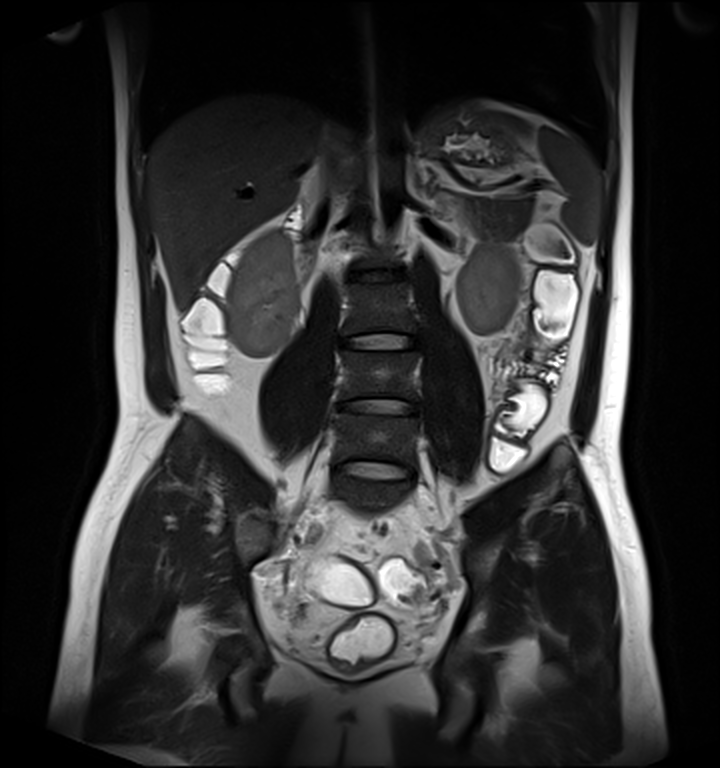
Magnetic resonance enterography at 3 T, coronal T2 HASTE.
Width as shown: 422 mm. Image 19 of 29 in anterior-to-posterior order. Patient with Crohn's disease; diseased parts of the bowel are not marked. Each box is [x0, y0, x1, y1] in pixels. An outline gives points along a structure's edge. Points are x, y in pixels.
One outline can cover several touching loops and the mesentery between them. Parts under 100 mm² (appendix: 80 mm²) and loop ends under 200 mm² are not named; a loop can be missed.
Seen on this image: the stomach to the left of the midline, the duodenum to the right of the midline, the jejunum/ileum to the left of the midline, the ascending colon to the right of the midline, the descending colon to the left of the midline, the sigmoid colon and the rectum.
The stomach lies at box [438, 110, 513, 169].
Duodenum: box [282, 202, 305, 241].
The jejunum/ileum lies at outline 520,340 517,355 526,360 567,346 567,363 557,389 552,391 541,379 527,375 518,375 507,385 500,385 492,379 488,358 498,348 515,346.
The ascending colon is seen at outline 234,250 239,252 239,259 225,296 227,331 233,344 229,360 231,385 223,393 208,395 192,379 178,320 198,295 210,270.
The descending colon appears in 2 parts: box [484, 376, 551, 475]; box [518, 220, 581, 359].
Sigmoid colon: box [304, 554, 429, 609].
The rectum lies at box [326, 612, 399, 675].